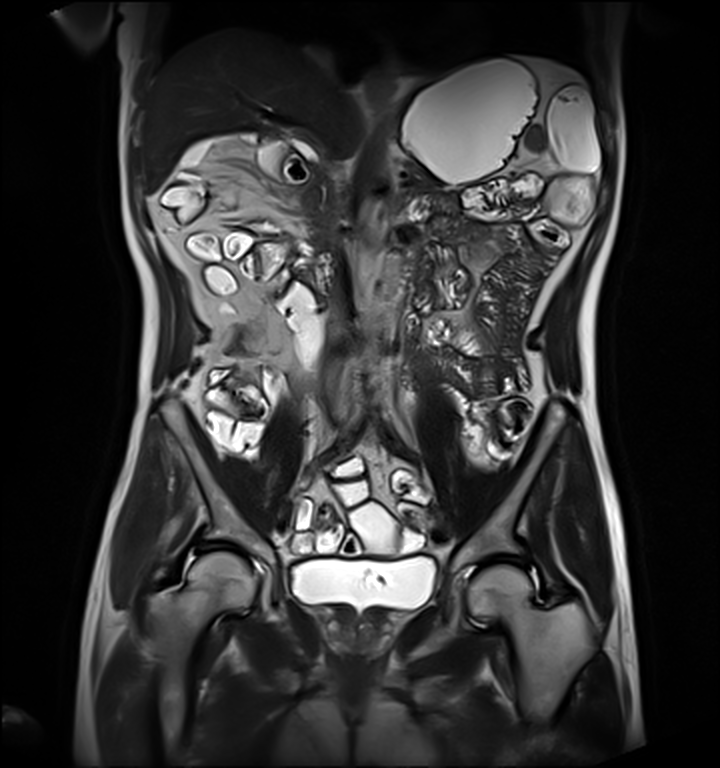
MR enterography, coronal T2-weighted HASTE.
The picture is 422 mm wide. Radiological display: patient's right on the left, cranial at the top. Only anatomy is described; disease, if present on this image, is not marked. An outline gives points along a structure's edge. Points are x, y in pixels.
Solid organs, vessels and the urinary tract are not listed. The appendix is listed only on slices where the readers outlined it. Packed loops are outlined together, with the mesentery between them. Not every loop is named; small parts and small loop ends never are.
Seen on this image: the stomach on the left side, the duodenum on both sides, the small intestine (jejunum and ileum) on both sides, the transverse colon on both sides, the descending colon on the left side and the sigmoid colon.
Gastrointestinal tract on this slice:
- Stomach: outline 492,54 513,56 533,70 539,82 539,105 517,142 515,155 501,171 475,183 448,187 400,149 396,141 400,112 416,88 464,62
- Duodenum: outline 268,134 301,140 317,152 319,159 313,164 313,175 305,185 286,185 260,171 254,154 258,140; outline 318,250 331,250 337,262 337,281 327,297 316,293 310,285 310,268; outline 412,196 425,196 431,202 433,213 427,223 416,225 406,219 404,208
- Small intestine (jejunum and ileum): outline 262,218 307,240 313,248 309,285 319,298 325,318 325,343 313,371 306,371 298,361 294,338 272,305 267,283 242,277 236,264 226,261 225,265 239,280 239,289 229,297 216,297 202,283 202,262 184,249 184,240 192,232 223,234 232,226; outline 214,366 235,366 246,380 257,380 258,368 269,366 283,372 289,380 289,397 271,410 259,451 251,459 222,449 206,431 202,394 206,374; outline 298,496 309,496 316,504 331,502 357,538 363,555 294,555 288,540; outline 396,468 413,472 431,494 429,511 433,523 427,530 423,549 411,555 398,555 404,524 396,511 396,496 388,485 388,478; outline 522,170 535,170 549,178 543,192 545,211 554,222 571,230 573,241 543,284 521,338 531,387 525,393 506,393 491,408 483,447 472,453 460,433 462,418 456,402 444,387 438,354 424,335 436,316 424,319 413,329 406,323 410,254 424,241 424,232 418,226 427,224 434,213 432,202 425,195 416,194 455,192 492,176, excluding the area inside outline 470,246 485,246 493,252 491,263 481,272 477,283 462,261 462,252 and outline 466,308 467,321 463,325 456,325 443,315 436,315 442,312 461,312
- Transverse colon: outline 180,170 199,174 209,184 211,194 207,211 191,227 178,227 158,201 162,190; outline 566,82 581,82 595,96 601,140 597,173 550,171 544,110 550,96
- Descending colon: outline 506,394 523,394 535,406 535,413 519,438 517,451 509,459 494,459 488,453 492,439 490,412; outline 556,172 595,172 595,207 581,227 564,227 546,211 544,192 550,176
- Sigmoid colon: outline 346,454 359,454 365,460 371,495 383,502 403,524 401,547 397,555 389,559 372,559 364,555 358,538 346,523 344,510 328,487 326,472